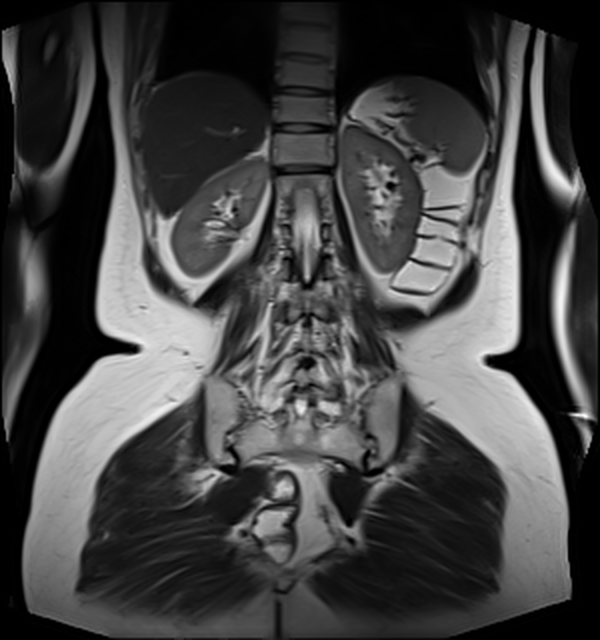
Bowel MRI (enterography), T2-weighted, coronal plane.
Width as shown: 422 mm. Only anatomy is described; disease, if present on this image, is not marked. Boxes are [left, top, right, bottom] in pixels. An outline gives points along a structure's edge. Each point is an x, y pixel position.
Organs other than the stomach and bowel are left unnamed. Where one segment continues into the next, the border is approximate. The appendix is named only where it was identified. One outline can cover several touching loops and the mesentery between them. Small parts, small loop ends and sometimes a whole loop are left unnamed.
The slice passes through the stomach to the left of the midline, the descending colon to the left of the midline and the rectum.
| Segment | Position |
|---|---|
| stomach | box [346, 74, 413, 135] |
| descending colon | outline 434,154 454,176 473,172 473,199 461,222 461,253 445,283 435,293 420,297 413,303 398,303 388,297 388,282 414,245 414,230 422,199 418,166 |
| rectum | box [250, 470, 301, 563] |